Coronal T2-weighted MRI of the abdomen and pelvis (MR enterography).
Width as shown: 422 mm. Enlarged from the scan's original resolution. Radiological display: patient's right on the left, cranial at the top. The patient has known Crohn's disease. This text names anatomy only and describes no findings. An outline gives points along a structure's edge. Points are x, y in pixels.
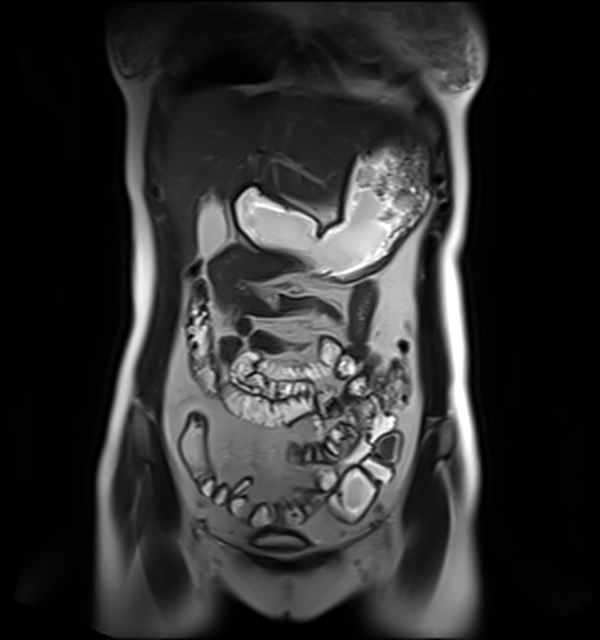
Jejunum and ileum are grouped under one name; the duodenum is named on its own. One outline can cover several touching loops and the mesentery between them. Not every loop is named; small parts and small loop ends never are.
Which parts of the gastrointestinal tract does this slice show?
The slice passes through the stomach on both sides of the midline, the small intestine on both sides of the midline, the transverse colon on both sides of the midline and the sigmoid colon on the patient's left.
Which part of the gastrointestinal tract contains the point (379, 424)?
Transverse colon.
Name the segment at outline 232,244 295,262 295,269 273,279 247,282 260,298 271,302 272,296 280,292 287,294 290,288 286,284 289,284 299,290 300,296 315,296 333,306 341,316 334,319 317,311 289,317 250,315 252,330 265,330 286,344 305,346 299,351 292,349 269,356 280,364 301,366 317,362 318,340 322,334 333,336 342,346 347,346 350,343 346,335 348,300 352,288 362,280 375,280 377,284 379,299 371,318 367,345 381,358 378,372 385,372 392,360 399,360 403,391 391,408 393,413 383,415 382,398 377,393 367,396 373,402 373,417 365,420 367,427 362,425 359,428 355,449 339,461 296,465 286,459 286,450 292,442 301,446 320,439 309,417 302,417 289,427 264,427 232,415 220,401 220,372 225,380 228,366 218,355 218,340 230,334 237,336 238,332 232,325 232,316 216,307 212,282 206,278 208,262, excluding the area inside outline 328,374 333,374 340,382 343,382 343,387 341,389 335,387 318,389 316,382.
Small intestine.
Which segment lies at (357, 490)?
Sigmoid colon.
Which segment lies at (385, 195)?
Stomach.